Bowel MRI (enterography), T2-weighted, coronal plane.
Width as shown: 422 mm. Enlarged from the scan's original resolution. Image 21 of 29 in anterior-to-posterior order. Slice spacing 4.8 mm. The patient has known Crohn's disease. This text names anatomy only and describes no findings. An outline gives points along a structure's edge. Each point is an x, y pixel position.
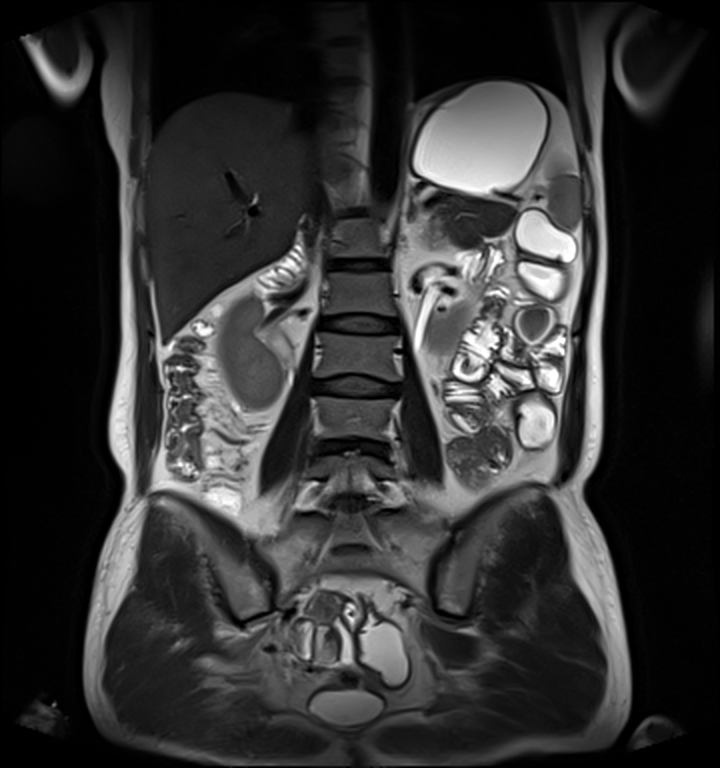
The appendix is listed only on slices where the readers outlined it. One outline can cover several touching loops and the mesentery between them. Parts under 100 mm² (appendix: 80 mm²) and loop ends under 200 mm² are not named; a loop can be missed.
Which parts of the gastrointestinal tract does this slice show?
The slice passes through the stomach to the left of the midline, the duodenum to the right of the midline, the small bowel on both sides of the midline, the ascending colon to the right of the midline, the descending colon to the left of the midline, the sigmoid colon and the rectum.
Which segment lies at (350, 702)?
Rectum.
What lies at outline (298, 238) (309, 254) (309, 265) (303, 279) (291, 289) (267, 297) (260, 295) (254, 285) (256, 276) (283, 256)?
Duodenum.
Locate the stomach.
Outline (488, 76) (525, 80) (549, 106) (549, 135) (527, 179) (505, 195) (476, 199) (414, 177) (408, 156) (426, 112) (464, 84).
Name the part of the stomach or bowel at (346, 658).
Small bowel.
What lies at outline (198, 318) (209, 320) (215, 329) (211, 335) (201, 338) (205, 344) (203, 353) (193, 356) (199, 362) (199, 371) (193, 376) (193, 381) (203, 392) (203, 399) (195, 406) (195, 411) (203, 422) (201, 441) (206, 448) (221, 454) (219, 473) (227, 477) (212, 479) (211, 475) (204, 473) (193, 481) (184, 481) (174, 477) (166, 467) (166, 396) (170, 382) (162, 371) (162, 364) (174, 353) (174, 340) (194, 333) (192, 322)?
Ascending colon.